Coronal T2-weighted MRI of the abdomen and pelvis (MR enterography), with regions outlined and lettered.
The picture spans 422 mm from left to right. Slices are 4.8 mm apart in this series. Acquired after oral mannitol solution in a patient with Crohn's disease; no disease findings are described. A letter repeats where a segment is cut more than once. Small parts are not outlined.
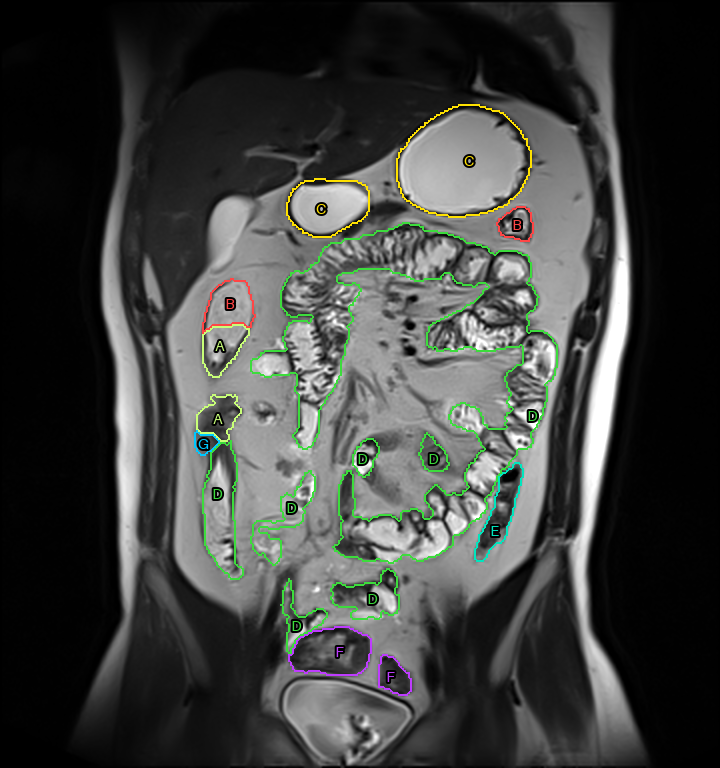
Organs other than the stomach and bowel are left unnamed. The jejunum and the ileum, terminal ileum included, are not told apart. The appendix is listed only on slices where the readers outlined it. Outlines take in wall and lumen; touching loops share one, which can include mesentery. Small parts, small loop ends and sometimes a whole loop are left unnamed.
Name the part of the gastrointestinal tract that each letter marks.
A: ascending colon
B: transverse colon
C: stomach
D: small intestine
E: descending colon
F: sigmoid colon
G: cecum